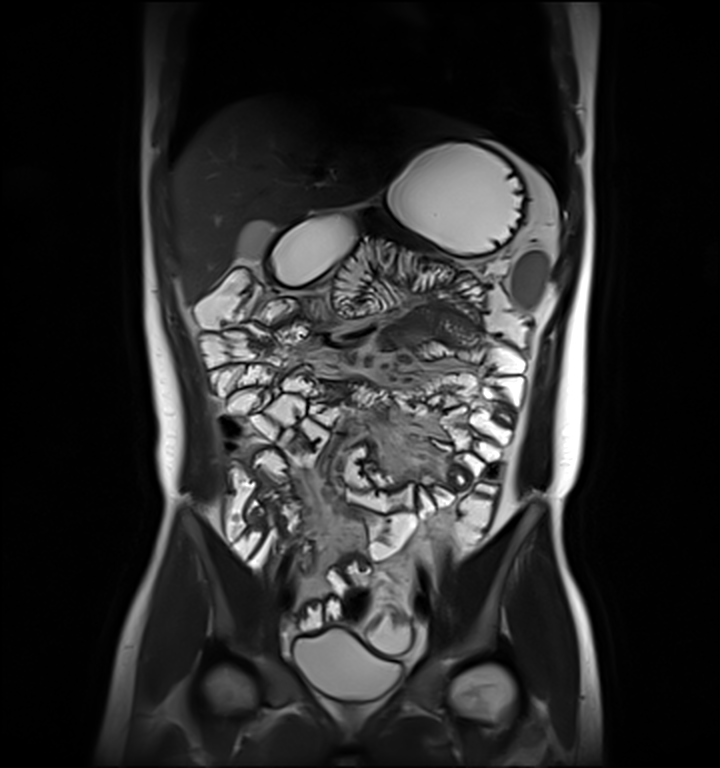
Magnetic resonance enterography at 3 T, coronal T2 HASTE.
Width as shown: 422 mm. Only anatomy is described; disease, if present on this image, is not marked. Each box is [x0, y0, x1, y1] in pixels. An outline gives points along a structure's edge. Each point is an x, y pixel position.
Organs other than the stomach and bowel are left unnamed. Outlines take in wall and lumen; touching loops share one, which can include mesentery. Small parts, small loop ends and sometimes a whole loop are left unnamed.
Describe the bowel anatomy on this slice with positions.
This slice shows the stomach on both sides of the midline, the small intestine on both sides of the midline, the cecum to the right of the midline, the ascending colon to the right of the midline, the transverse colon to the right of the midline, the descending colon to the left of the midline and the sigmoid colon.
The stomach lies in 2 separate regions: box [262, 212, 359, 289]; box [384, 138, 529, 259].
Small intestine: outline 362,236 389,236 419,250 420,262 433,260 463,266 487,282 483,329 525,356 527,387 513,439 503,450 501,461 490,463 453,505 424,519 401,551 374,563 369,583 354,585 343,596 339,623 306,633 296,625 296,612 306,600 323,598 330,591 324,579 326,570 346,554 366,553 362,522 340,511 338,458 352,444 367,438 375,442 379,467 394,478 415,480 420,470 443,478 446,454 430,443 430,438 446,439 438,421 440,412 432,409 412,413 392,403 387,407 356,409 342,419 333,428 317,465 309,471 295,467 291,470 295,491 305,506 299,533 286,537 261,571 252,571 238,559 230,544 246,531 244,508 256,493 258,482 239,459 232,459 232,450 242,437 242,422 224,415 222,400 210,391 198,338 243,324 272,296 315,294 323,296 331,310 334,272, not counting the area inside outline 398,308 405,308 403,315 377,334 377,347 382,352 407,346 424,362 455,358 473,366 475,371 450,371 435,389 400,391 380,387 361,375 322,379 314,375 309,365 284,369 286,350 303,342 312,330 333,326 336,314 346,320 361,320 and outline 476,398 485,400 489,405 474,405 474,400.
The cecum occupies outline 230,460 239,460 257,482 255,493 243,508 245,531 233,543 224,539 220,529 220,494.
The ascending colon occupies outline 222,414 237,420 241,426 241,437 231,451 224,449 218,427 218,418.
The transverse colon occupies box [190, 266, 265, 333].
The descending colon occupies outline 500,256 511,258 503,287 525,315 535,320 531,355 524,355 519,347 508,345 484,327 484,316 490,309 494,288 489,279 478,275 478,268 484,260.
Sigmoid colon, 2 separate parts: box [342, 570, 415, 657]; outline 496,462 505,462 505,473 493,525 471,553 458,555 456,542 450,533 456,517 456,504 472,489 484,470.